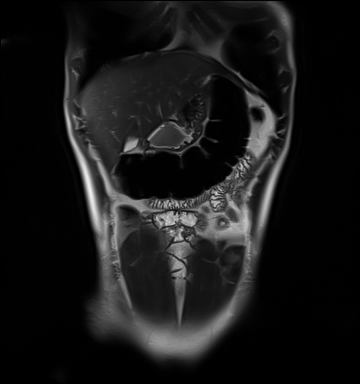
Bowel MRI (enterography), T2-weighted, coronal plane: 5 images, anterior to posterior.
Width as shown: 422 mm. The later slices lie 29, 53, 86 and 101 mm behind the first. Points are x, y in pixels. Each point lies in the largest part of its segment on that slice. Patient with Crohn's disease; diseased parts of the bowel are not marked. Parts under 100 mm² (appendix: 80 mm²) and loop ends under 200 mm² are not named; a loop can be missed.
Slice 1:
Stomach (175, 135), small intestine (jejunum and ileum) (168, 221), transverse colon (162, 174), descending colon (235, 253).
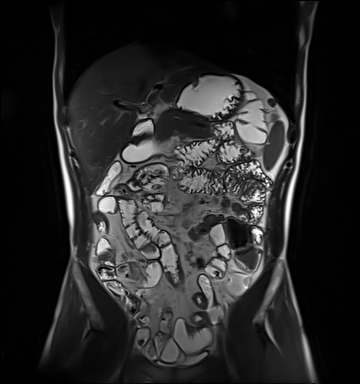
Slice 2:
Stomach (216, 97), duodenum (146, 126), small intestine (jejunum and ileum) (256, 231), transverse colon (112, 177), descending colon (247, 258), sigmoid colon (205, 284).
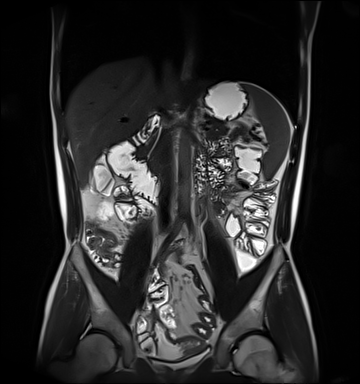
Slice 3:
Stomach (225, 101), duodenum (122, 158), small intestine (jejunum and ileum) (142, 326), cecum (93, 238), ascending colon (101, 160), transverse colon (103, 180), descending colon (248, 155), sigmoid colon (208, 323).
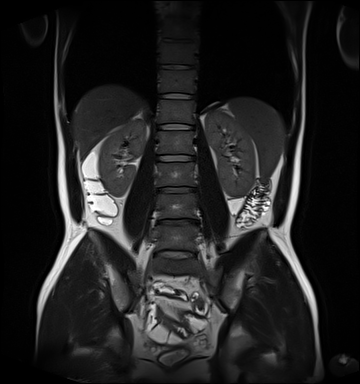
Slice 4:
Small intestine (jejunum and ileum) (152, 313), ascending colon (100, 203), descending colon (235, 205), sigmoid colon (197, 320), rectum (169, 358).
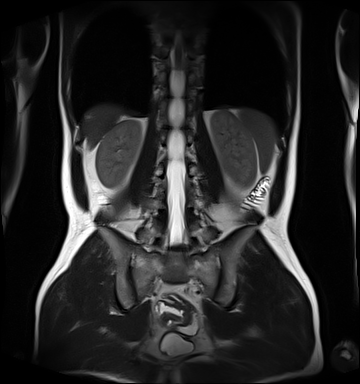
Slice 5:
Small intestine (jejunum and ileum) (174, 311), sigmoid colon (188, 319), rectum (177, 342).
In order along the tract: stomach (slices 1, 2 and 3); duodenum (slices 2 and 3); small intestine (jejunum and ileum) (slices 1, 2, 3, 4 and 5); cecum (slice 3); ascending colon (slices 3 and 4); transverse colon (slices 1, 2 and 3); descending colon (slices 1, 2, 3 and 4); sigmoid colon (slices 2, 3, 4 and 5); rectum (slices 4 and 5).